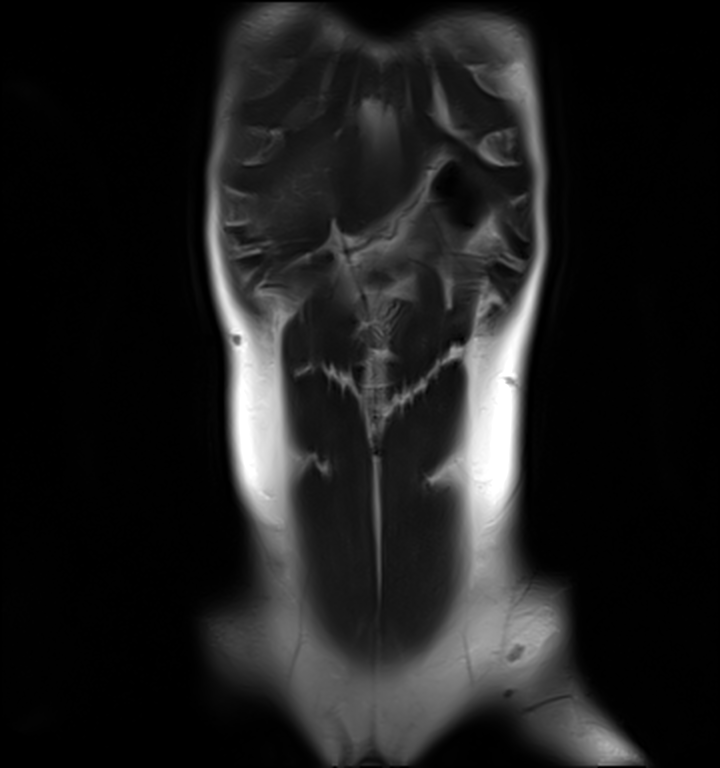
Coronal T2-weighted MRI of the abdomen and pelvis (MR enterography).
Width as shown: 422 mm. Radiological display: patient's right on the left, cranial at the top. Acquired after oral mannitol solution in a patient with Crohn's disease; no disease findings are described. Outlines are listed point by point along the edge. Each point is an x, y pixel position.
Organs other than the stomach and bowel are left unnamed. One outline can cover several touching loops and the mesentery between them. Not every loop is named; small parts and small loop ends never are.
Seen on this image: the transverse colon on both sides.
Transverse colon: outline 448,162 469,166 491,192 485,219 459,247 444,247 435,257 424,257 419,269 385,287 374,287 365,279 329,289 284,285 282,278 288,268 318,254 331,254 340,264 359,264 374,250 391,256 412,227 416,214 432,201 432,182.